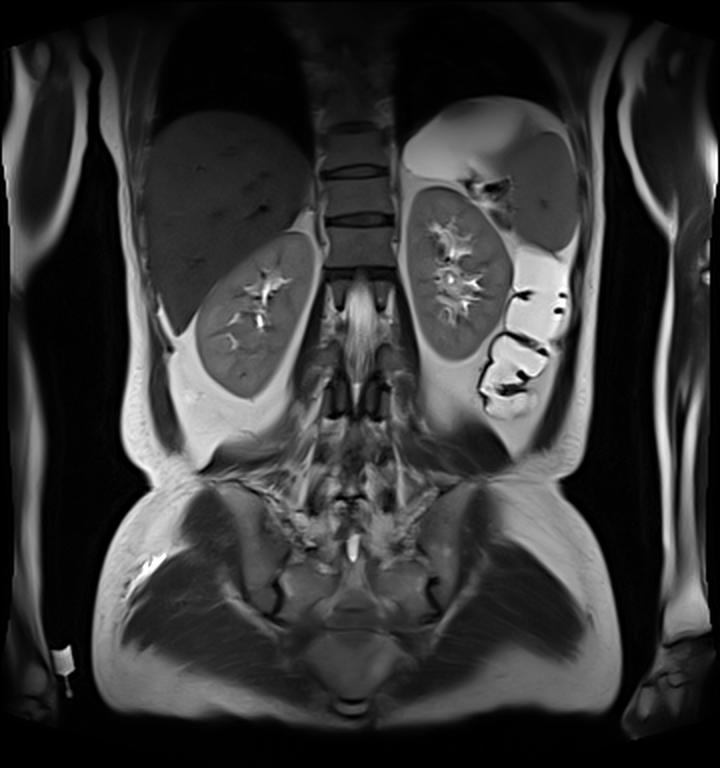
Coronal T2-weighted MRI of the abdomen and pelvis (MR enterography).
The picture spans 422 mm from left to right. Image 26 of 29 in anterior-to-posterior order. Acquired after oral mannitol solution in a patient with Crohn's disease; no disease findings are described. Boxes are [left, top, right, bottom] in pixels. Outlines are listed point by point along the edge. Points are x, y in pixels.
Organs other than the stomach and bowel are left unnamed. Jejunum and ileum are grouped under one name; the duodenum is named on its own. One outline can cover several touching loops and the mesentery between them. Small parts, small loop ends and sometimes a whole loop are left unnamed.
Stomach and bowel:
- Stomach: box [400, 94, 527, 185]
- Descending colon: outline 526,244 557,254 571,270 571,289 549,361 527,384 535,394 535,403 523,415 496,419 484,413 476,384 488,344 502,329 506,304 512,295 514,252